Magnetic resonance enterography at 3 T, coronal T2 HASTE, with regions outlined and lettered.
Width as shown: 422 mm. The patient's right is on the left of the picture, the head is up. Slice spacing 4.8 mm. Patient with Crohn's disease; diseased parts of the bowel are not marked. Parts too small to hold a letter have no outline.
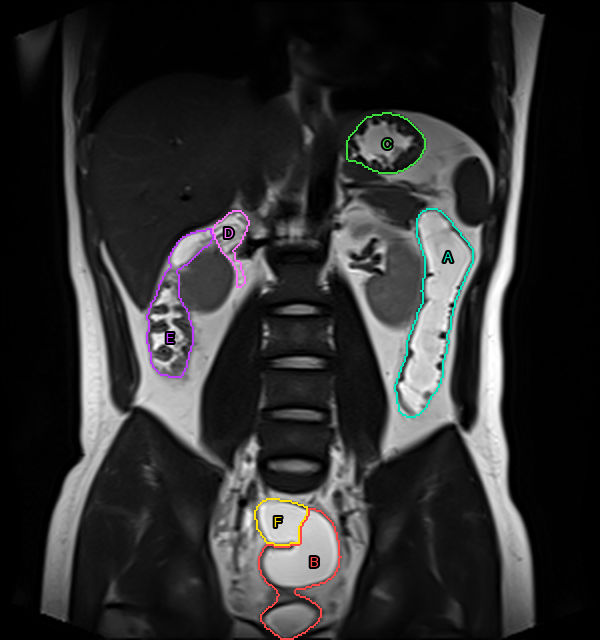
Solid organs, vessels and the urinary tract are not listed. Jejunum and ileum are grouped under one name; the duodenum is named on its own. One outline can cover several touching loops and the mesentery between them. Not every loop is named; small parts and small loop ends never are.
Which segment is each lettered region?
A: descending colon
B: rectum
C: stomach
D: duodenum
E: ascending colon
F: sigmoid colon